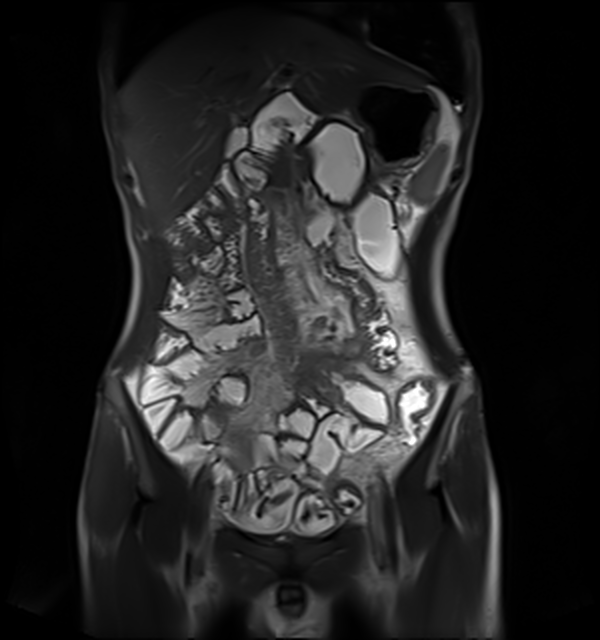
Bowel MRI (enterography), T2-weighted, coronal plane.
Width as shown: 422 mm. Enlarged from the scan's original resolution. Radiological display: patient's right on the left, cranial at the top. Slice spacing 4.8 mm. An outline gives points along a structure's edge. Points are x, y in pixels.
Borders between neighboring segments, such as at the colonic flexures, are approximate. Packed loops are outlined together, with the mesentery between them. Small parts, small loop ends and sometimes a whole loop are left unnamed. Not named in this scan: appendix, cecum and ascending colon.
Seen on this image: the stomach, the jejunum/ileum on both sides of the midline, the transverse colon, the descending colon to the left of the midline and the sigmoid colon to the left of the midline.
Stomach: outline 372,84 423,90 437,104 437,113 433,135 421,161 403,171 372,165 371,183 351,209 330,205 316,191 308,173 308,160 297,147 286,145 271,159 262,159 250,151 248,124 258,106 272,94 293,90 320,114 345,120 344,106 348,96 354,90.
The jejunum/ileum lies at outline 242,148 249,148 252,154 265,160 269,172 269,183 261,197 271,209 259,197 247,200 247,267 253,289 265,310 271,341 267,342 265,353 259,357 250,357 241,349 212,355 199,375 185,384 183,401 198,408 203,406 210,386 222,374 239,370 249,378 249,397 241,409 231,414 229,425 238,430 259,432 272,423 276,412 285,410 294,399 294,392 284,380 303,378 318,364 331,366 350,378 367,378 387,394 391,408 387,425 355,416 360,426 389,431 383,437 374,437 361,451 346,453 341,458 339,467 329,476 329,485 335,482 333,501 345,515 339,516 333,529 317,537 302,537 291,531 254,533 226,519 214,505 208,466 182,469 172,463 156,443 158,438 148,433 138,403 138,372 152,355 152,332 156,320 162,319 158,304 170,279 164,230 192,201 194,186 207,182 222,160, not counting the area inside outline 242,230 243,230 243,251 242,251 and outline 206,300 211,302 203,308 209,327 199,339 194,339 185,329 174,325 166,317 185,312 196,302.
Transverse colon: outline 388,170 397,172 401,178 393,208 401,220 405,240 405,263 401,271 391,279 378,277 362,261 356,249 356,236 347,219 345,223 339,222 331,251 335,263 346,270 357,270 387,308 391,327 399,338 397,365 389,375 382,375 372,371 363,361 350,361 349,367 363,376 350,377 331,365 318,363 303,377 284,379 266,310 254,289 248,267 248,200 259,198 273,212 279,237 285,240 289,236 291,245 285,254 285,263 291,268 287,278 287,297 297,322 299,345 306,348 323,346 334,354 341,354 344,340 354,333 350,300 343,285 330,283 320,275 316,252 304,239 304,224 316,204 325,204 340,216 349,216 372,180.
The descending colon appears in 2 parts: outline 398,172 405,176 403,178 403,191 405,192 407,203 409,204 409,217 407,219 398,217 394,211 396,200 398,199 398,190 402,185 402,178; outline 410,376 435,376 433,409 423,419 405,405 398,405 398,388.
The sigmoid colon appears in 2 parts: outline 338,480 349,480 361,492 363,503 351,515 342,513 334,501 334,484; outline 402,406 421,420 421,433 413,443 404,443 400,439 398,408.